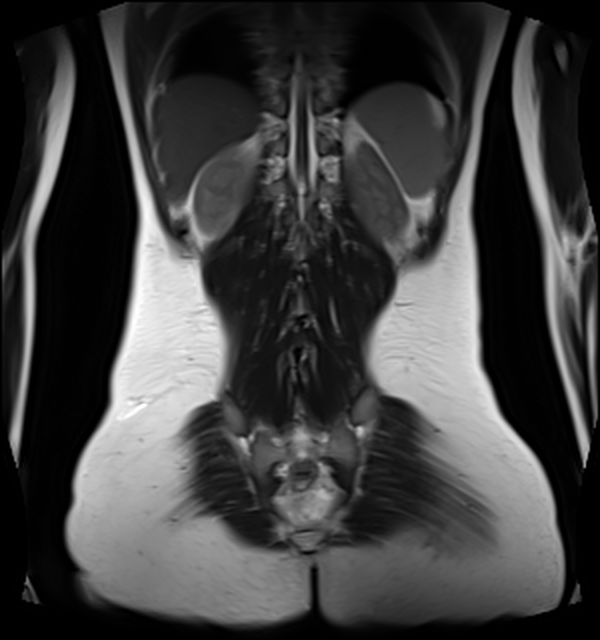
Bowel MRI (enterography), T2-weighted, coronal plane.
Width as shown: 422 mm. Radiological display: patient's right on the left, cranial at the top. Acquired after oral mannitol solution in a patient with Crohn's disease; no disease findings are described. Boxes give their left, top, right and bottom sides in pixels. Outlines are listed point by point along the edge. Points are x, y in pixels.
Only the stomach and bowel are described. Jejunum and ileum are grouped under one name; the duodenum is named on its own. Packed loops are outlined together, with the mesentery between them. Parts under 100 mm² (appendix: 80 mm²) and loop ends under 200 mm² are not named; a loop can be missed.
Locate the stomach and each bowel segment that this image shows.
Rectum: box left=282, top=486, right=329, bottom=525.